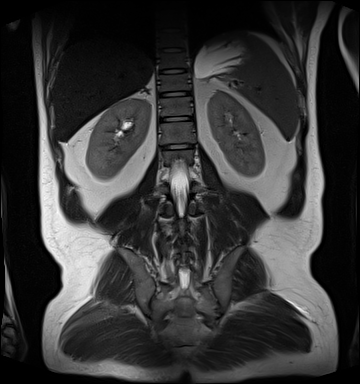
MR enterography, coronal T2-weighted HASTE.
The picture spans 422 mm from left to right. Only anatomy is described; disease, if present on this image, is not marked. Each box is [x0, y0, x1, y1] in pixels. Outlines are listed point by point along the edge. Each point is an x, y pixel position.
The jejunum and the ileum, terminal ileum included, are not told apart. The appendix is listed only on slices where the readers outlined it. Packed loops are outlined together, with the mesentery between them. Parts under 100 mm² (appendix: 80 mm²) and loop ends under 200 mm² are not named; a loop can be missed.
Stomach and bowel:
- Stomach: box [192, 40, 243, 79]